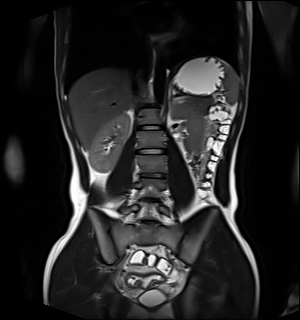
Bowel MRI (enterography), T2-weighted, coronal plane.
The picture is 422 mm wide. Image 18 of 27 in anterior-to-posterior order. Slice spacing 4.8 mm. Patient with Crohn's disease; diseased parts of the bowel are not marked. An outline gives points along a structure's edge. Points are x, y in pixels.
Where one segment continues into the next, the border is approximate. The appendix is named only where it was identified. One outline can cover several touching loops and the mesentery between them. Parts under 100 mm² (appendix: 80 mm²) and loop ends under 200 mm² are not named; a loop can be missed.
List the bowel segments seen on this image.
This slice shows the stomach on the left side, the small intestine on both sides, the descending colon on the left side, the sigmoid colon on both sides and the rectum.
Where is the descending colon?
Outline 219,94 222,94 225,97 225,101 231,113 231,123 221,154 216,162 207,200 204,201 196,194 196,189 199,187 198,183 202,181 206,162 210,157 210,152 206,149 207,141 210,135 216,129 213,123 208,118 208,108 215,102 215,96.
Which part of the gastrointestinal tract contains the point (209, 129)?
Small intestine.
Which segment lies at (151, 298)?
Rectum.